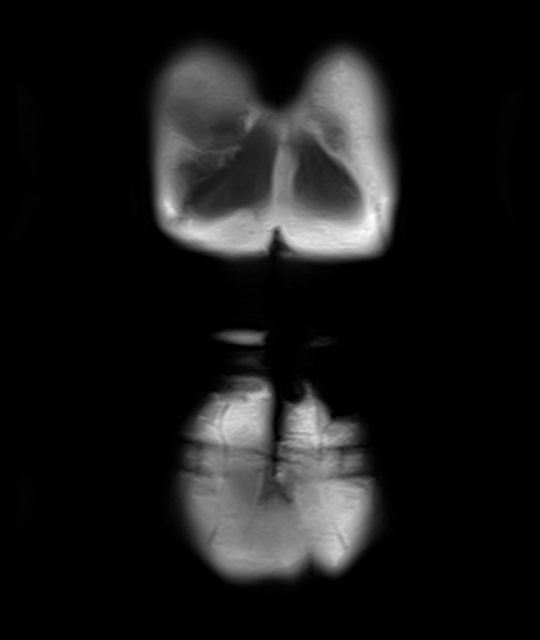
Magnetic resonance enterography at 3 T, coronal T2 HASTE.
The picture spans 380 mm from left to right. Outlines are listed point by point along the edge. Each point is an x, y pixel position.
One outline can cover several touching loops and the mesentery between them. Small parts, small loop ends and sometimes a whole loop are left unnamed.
None of the segments from stomach to rectum is seen here.